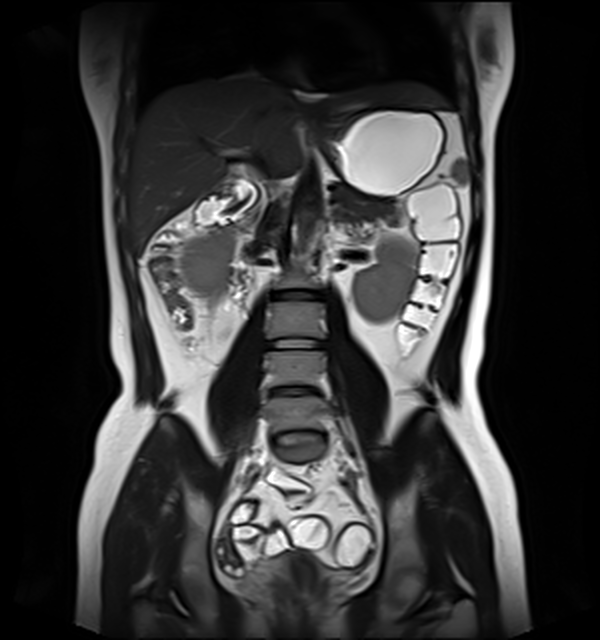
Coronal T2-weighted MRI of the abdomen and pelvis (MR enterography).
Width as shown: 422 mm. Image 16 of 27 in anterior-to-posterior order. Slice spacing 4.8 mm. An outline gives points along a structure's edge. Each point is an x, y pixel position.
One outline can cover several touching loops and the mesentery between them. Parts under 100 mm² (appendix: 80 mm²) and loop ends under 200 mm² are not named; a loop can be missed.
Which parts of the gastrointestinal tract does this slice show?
This slice shows the stomach on the patient's left, the duodenum on the patient's right, the small bowel, the ascending colon on the patient's right, the descending colon on the patient's left and the sigmoid colon.
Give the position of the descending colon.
Outline (434, 182) (451, 184) (459, 196) (463, 220) (459, 240) (461, 251) (435, 323) (415, 349) (404, 357) (394, 328) (416, 277) (416, 260) (420, 253) (420, 244) (410, 233) (410, 218) (404, 200) (412, 190).
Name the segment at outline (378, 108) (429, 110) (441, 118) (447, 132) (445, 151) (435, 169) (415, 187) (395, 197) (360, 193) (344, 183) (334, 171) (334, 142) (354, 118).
Stomach.
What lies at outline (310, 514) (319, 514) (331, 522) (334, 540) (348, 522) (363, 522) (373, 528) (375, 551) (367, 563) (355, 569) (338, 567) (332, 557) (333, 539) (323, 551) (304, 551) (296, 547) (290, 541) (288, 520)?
Sigmoid colon.
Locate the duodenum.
Outline (236, 178) (249, 178) (255, 182) (261, 192) (259, 201) (241, 221) (233, 225) (196, 231) (192, 227) (194, 206) (202, 198) (219, 192); outline (236, 260) (245, 262) (253, 270) (251, 291) (243, 301) (236, 301) (230, 291) (230, 266).